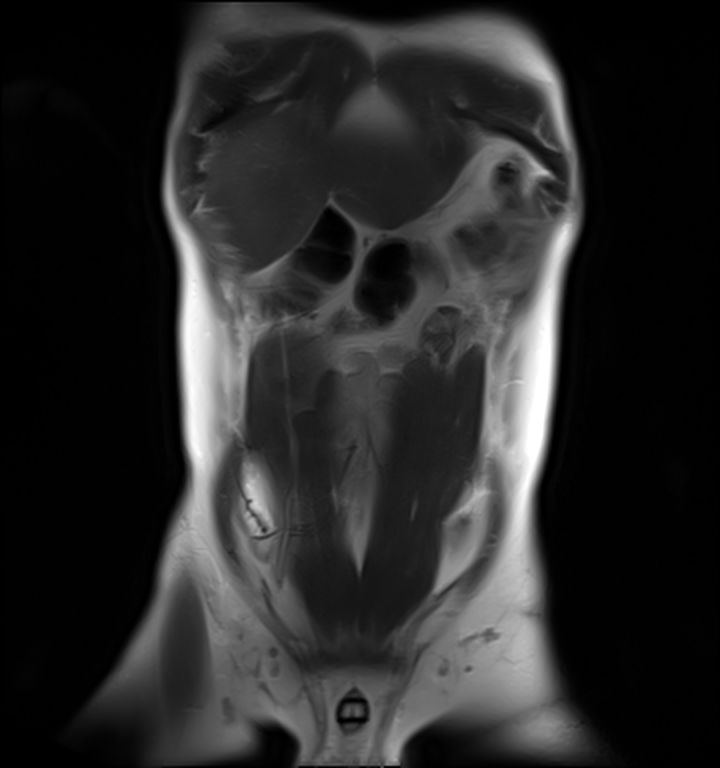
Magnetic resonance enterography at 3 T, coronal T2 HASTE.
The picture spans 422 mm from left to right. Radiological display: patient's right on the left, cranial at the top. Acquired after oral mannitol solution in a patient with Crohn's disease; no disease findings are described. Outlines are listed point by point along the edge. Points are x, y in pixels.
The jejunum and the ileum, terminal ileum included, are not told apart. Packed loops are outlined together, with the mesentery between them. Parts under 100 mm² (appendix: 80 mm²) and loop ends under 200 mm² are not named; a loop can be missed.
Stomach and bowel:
- Small bowel: outline 250,452 265,462 281,500 281,541 277,553 269,559 260,559 254,553 240,523 238,460; outline 442,306 453,306 473,320 469,343 481,348 483,359 479,367 470,369 458,365 459,349 445,365 426,361 422,351 422,326
- Transverse colon: outline 294,282 307,286 315,294 313,299 297,309 276,307 272,311 270,302 276,296 289,298; outline 326,206 337,208 355,230 353,265 349,275 337,285 324,285 309,275 296,273 290,265 292,254 304,243; outline 382,238 403,238 421,248 429,256 431,267 415,274 413,301 391,325 363,331 340,329 338,322 342,318 360,317 354,305 354,286 364,256; outline 488,224 495,228 495,249 485,261 478,263 468,255 456,232 460,228 477,230; outline 508,160 515,162 521,172 515,195 500,191 494,185 494,168